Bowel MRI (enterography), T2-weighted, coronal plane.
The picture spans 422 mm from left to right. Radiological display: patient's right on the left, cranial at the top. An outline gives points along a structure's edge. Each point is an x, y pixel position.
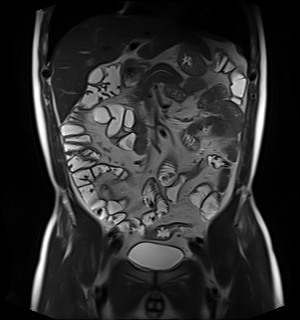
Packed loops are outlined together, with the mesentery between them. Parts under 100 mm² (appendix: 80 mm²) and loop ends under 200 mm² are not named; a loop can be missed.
The stomach lies at outline (184, 45) (192, 46) (198, 55) (205, 61) (207, 70) (204, 74) (193, 76) (182, 70) (178, 63) (178, 57) (181, 53) (181, 47).
Duodenum: outline (129, 57) (134, 57) (144, 61) (146, 62) (147, 65) (133, 85) (126, 86) (121, 81) (122, 65) (123, 62).
The small intestine lies in 5 separate regions: outline (88, 146) (93, 147) (100, 152) (101, 156) (98, 160) (99, 163) (119, 166) (125, 168) (129, 172) (130, 175) (126, 180) (117, 180) (111, 172) (105, 172) (93, 182) (94, 188) (97, 191) (100, 189) (103, 184) (106, 185) (111, 191) (110, 197) (112, 199) (117, 200) (123, 197) (127, 197) (128, 204) (123, 211) (127, 214) (129, 219) (133, 217) (139, 218) (143, 213) (149, 209) (142, 201) (142, 188) (148, 178) (157, 178) (157, 170) (165, 158) (172, 158) (177, 166) (176, 176) (167, 186) (160, 187) (161, 195) (169, 209) (168, 212) (157, 218) (150, 226) (146, 228) (144, 233) (122, 232) (107, 221) (100, 220) (84, 202) (71, 177) (71, 173) (79, 169) (89, 168) (97, 163) (95, 158) (87, 158) (84, 160) (79, 155) (72, 154) (73, 151); outline (105, 104) (121, 104) (133, 108) (136, 119) (142, 121) (146, 125) (147, 149) (144, 154) (137, 154) (133, 150) (122, 149) (113, 144) (105, 135) (106, 125) (96, 122) (92, 115) (94, 108); outline (188, 78) (201, 79) (205, 83) (205, 86) (191, 93) (181, 102) (175, 101) (163, 92) (163, 88) (168, 82) (175, 82) (181, 88) (183, 88) (184, 83); outline (217, 84) (221, 84) (226, 88) (229, 100) (239, 107) (242, 113) (240, 129) (241, 138) (237, 148) (237, 157) (234, 162) (231, 162) (227, 159) (224, 148) (236, 137) (235, 135) (231, 137) (213, 136) (210, 133) (210, 128) (208, 127) (200, 130) (195, 135) (199, 140) (199, 147) (195, 151) (189, 150) (181, 142) (181, 135) (183, 131) (191, 123) (211, 114) (208, 111) (198, 108) (197, 102) (205, 91); outline (222, 168) (228, 169) (230, 175) (225, 191) (221, 197) (219, 206) (214, 215) (208, 221) (201, 220) (200, 210) (189, 201) (188, 195) (195, 187) (202, 183) (207, 183) (209, 186) (212, 187) (212, 192) (217, 192) (219, 171).
The cecum lies at outline (71, 153) (73, 156) (79, 156) (83, 161) (87, 159) (95, 159) (96, 163) (89, 167) (79, 168) (70, 172) (66, 164) (65, 157) (69, 158).
The ascending colon lies at outline (116, 62) (121, 64) (120, 93) (101, 100) (90, 109) (80, 111) (83, 118) (80, 123) (85, 128) (85, 132) (91, 136) (92, 141) (87, 146) (72, 150) (70, 156) (66, 157) (62, 146) (63, 139) (59, 131) (60, 126) (66, 121) (74, 105) (87, 89) (86, 86) (92, 85) (95, 87) (97, 84) (99, 84) (105, 75) (104, 70) (109, 65).
The transverse colon is seen at outline (218, 50) (226, 53) (228, 55) (228, 58) (220, 70) (221, 72) (214, 72) (212, 70) (211, 65) (213, 62) (214, 54).
The descending colon lies at outline (229, 58) (234, 62) (236, 66) (243, 66) (247, 79) (245, 92) (240, 105) (237, 105) (230, 100) (230, 82) (228, 76) (221, 71).
Sigmoid colon, 2 separate parts: outline (173, 222) (188, 223) (191, 225) (191, 228) (179, 236) (175, 232) (167, 240) (156, 240) (144, 237) (146, 230) (150, 231) (159, 225) (169, 224); outline (212, 154) (222, 157) (224, 160) (230, 163) (230, 165) (221, 168) (214, 168) (205, 160) (203, 167) (199, 171) (200, 172) (196, 176) (184, 181) (184, 183) (178, 192) (177, 201) (175, 203) (170, 202) (165, 195) (165, 188) (174, 182) (181, 173) (186, 173) (194, 168) (200, 159) (204, 161) (207, 156) (210, 156).